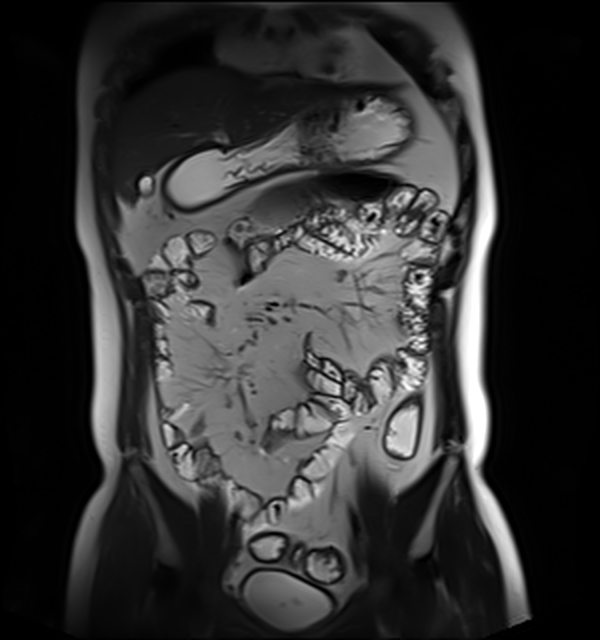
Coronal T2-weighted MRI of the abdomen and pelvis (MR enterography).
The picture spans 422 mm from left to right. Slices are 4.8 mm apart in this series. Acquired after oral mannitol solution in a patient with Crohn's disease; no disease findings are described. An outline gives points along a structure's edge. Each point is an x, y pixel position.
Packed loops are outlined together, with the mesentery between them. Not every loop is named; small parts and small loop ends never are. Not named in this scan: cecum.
This slice shows the stomach on both sides of the midline, the small bowel on both sides of the midline, the ascending colon to the right of the midline, the transverse colon on both sides of the midline, the descending colon to the left of the midline and the sigmoid colon.
{"stomach": "outline 362,90 387,92 403,100 413,112 415,137 389,161 282,173 244,187 223,201 193,213 182,213 164,201 160,193 164,172 194,150 208,144 239,146 246,142 261,142 294,116", "small bowel": "outline 400,180 435,190 439,207 449,214 435,272 425,381 413,391 398,387 369,413 351,418 355,437 311,503 297,511 284,509 273,525 246,529 223,491 176,473 162,443 152,377 158,310 146,301 140,274 170,236 183,238 188,230 217,236 213,249 193,260 199,278 193,289 175,279 169,282 179,288 165,296 171,320 165,343 173,375 155,382 157,395 164,408 191,404 175,425 186,442 197,444 195,463 202,478 223,470 264,502 285,496 298,464 322,445 326,434 305,439 286,435 273,451 260,455 268,418 310,395 298,375 306,340 314,354 360,376 372,360 393,356 406,343 396,316 404,277 400,248 408,238 398,237 388,225 377,234 371,251 349,261 332,261 290,245 249,283 252,266 246,246 260,234 291,228 326,204 351,210 379,200; outline 190,298 205,300 213,306 215,321 211,327 202,329 184,315 182,306", "ascending colon": "outline 224,232 249,254 251,279 243,287 236,287 230,281 234,258 220,243 220,236", "transverse colon": "outline 334,168 383,170 399,176 399,181 379,199 361,203 326,203 287,229 260,233 245,246 247,251 224,231 234,218 248,213 252,202 264,188", "descending colon": "outline 414,390 423,394 423,425 419,429 386,429 382,425 386,416", "sigmoid colon": "outline 258,532 283,532 292,542 303,542 308,548 335,546 345,558 347,571 341,581 324,585 310,579 285,559 277,563 254,561 246,549 246,542; outline 384,428 421,428 421,439 415,457 407,461 388,457 382,449"}